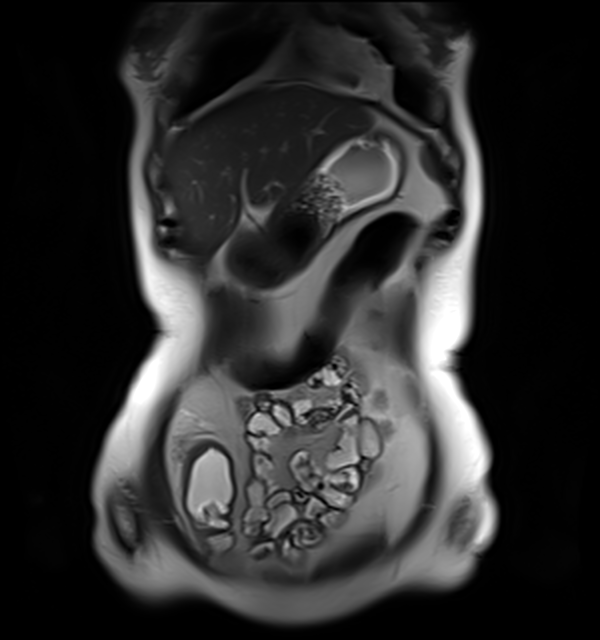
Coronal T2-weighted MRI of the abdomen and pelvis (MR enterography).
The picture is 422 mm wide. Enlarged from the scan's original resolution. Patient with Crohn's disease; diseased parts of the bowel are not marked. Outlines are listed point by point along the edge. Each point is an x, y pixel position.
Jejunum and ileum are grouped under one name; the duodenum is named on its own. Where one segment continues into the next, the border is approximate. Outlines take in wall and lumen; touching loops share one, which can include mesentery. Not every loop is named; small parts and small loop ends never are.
Stomach: outline 360,134 387,134 401,146 405,173 395,197 340,225 305,269 285,283 271,289 258,289 236,279 224,263 228,242 238,232 257,232 278,202 304,179 332,146.
The small intestine lies in 2 separate regions: outline 200,440 221,444 233,462 235,499 231,510 231,531 235,534 235,545 219,555 210,553 202,543 200,532 194,529 182,505 184,466 188,452; outline 336,352 343,352 349,358 351,369 363,374 369,382 369,391 361,400 361,413 376,422 389,422 391,426 391,431 385,436 383,451 375,460 383,466 383,475 345,510 347,515 341,525 328,527 317,547 303,550 301,563 286,563 275,553 265,559 254,559 248,555 252,540 240,531 242,512 246,507 244,486 250,477 250,448 244,441 244,422 234,402 236,398 253,398 262,392 283,400 298,388 307,388 302,380, not counting the area inside outline 330,422 337,424 339,435 333,447 325,452 321,465 314,461 309,449 298,447 287,458 287,469 295,480 295,485 280,487 274,479 276,464 270,453 272,438 279,436 284,430 287,430 285,433 288,436 317,434.
The transverse colon lies at outline 390,210 415,214 421,227 407,244 397,269 377,285 359,292 357,303 351,308 327,361 299,383 285,389 248,389 238,383 228,371 236,360 267,356 280,362 291,362 296,357 300,336 318,315 318,304 330,272 348,251 356,232 376,216.